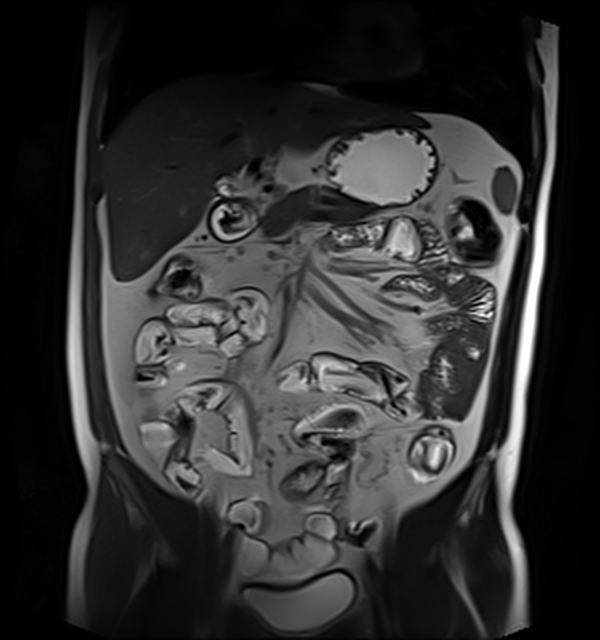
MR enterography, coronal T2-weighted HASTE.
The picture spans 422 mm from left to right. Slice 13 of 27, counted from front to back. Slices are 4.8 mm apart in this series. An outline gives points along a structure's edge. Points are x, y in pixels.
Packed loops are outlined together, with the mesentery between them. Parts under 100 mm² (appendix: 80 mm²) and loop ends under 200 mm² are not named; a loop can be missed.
Stomach, 2 separate parts: outline (236, 196) (247, 198) (253, 204) (259, 223) (247, 237) (233, 243) (222, 243) (210, 235) (206, 216) (216, 200); outline (380, 126) (411, 126) (423, 132) (437, 150) (439, 163) (433, 185) (419, 199) (403, 207) (376, 207) (356, 201) (338, 193) (326, 179) (326, 154) (336, 140) (364, 128).
The duodenum is seen at outline (332, 226) (353, 226) (353, 245) (341, 251) (322, 251) (320, 238).
The small intestine lies in 4 separate regions: outline (244, 286) (259, 288) (269, 298) (267, 333) (259, 343) (250, 345) (233, 359) (228, 359) (209, 343) (176, 345) (171, 350) (171, 357) (181, 360) (185, 367) (168, 367) (167, 383) (163, 387) (148, 387) (134, 381) (136, 364) (132, 344) (144, 320) (161, 316) (170, 304) (178, 300) (229, 298) (234, 290); outline (204, 378) (235, 382) (247, 396) (255, 438) (253, 473) (249, 477) (232, 477) (216, 467) (218, 454) (226, 449) (228, 428) (219, 413) (204, 409) (193, 416) (195, 431) (189, 448) (189, 461) (203, 480) (203, 493) (199, 499) (188, 499) (164, 477) (164, 458) (152, 455) (142, 445) (138, 424) (144, 418) (165, 418) (176, 398) (192, 382); outline (326, 404) (345, 404) (359, 412) (357, 423) (347, 432) (353, 440) (349, 479) (341, 505) (331, 510) (337, 522) (337, 559) (307, 577) (291, 581) (276, 579) (267, 573) (248, 575) (238, 563) (244, 532) (224, 519) (224, 510) (234, 500) (259, 498) (265, 504) (259, 537) (272, 548) (283, 546) (304, 531) (302, 506) (317, 506) (324, 501) (322, 472) (330, 458) (317, 447) (300, 447) (290, 432) (296, 420); outline (400, 214) (435, 224) (451, 257) (495, 286) (495, 317) (487, 363) (471, 409) (463, 421) (422, 417) (422, 382) (418, 376) (428, 367) (430, 354) (438, 343) (438, 338) (426, 331) (424, 320) (450, 308) (439, 299) (424, 301) (409, 291) (384, 291) (382, 286) (390, 278) (398, 274) (415, 274) (416, 266) (390, 257) (379, 249) (363, 245) (352, 247) (356, 241) (354, 224) (368, 218) (391, 218).
The ascending colon occupies outline (186, 270) (197, 274) (201, 286) (197, 299) (178, 299) (171, 295) (148, 297) (148, 288) (162, 272) (175, 274).
The transverse colon lies in 2 separate regions: outline (174, 254) (185, 254) (193, 262) (193, 271) (186, 269) (175, 273) (164, 273) (162, 271) (164, 264); outline (202, 268) (207, 268) (213, 274) (213, 285) (209, 289) (200, 285) (198, 272).
The descending colon occupies outline (458, 196) (481, 200) (499, 226) (501, 241) (497, 257) (489, 267) (468, 265) (456, 253) (446, 227) (446, 216) (450, 202).
The sigmoid colon lies in 4 separate regions: outline (314, 352) (331, 352) (356, 360) (377, 360) (391, 366) (398, 374) (407, 374) (411, 378) (407, 389) (421, 398) (421, 413) (413, 421) (402, 421) (383, 407) (349, 393) (284, 391) (274, 385) (274, 374) (284, 364) (305, 360); outline (308, 460) (319, 460) (327, 464) (321, 472) (321, 485) (303, 499) (284, 497) (280, 491) (280, 482) (296, 466); outline (342, 516) (373, 516) (381, 524) (381, 533) (365, 549) (352, 547) (338, 539) (336, 518); outline (428, 424) (441, 424) (451, 430) (455, 457) (433, 481) (416, 483) (408, 473) (406, 452) (410, 440).